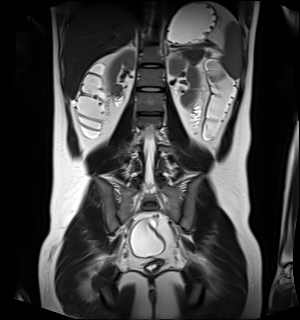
Bowel MRI (enterography), T2-weighted, coronal plane.
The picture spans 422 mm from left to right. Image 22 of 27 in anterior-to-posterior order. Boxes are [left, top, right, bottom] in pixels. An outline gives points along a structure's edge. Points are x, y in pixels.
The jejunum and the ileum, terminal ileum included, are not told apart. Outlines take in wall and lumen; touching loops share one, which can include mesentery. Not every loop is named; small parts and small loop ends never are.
Stomach: box [165, 1, 217, 45].
The small intestine (jejunum and ileum) occupies box [190, 102, 201, 126].
The ascending colon is seen at box [72, 62, 105, 138].
The descending colon lies at outline 214,52 220,52 222,54 218,58 218,60 230,76 235,80 236,92 216,135 211,140 206,141 201,136 201,126 204,119 204,111 210,91 206,79 206,73 203,68 203,62 205,59 209,58.
The sigmoid colon occupies outline 146,216 152,217 157,221 157,226 155,228 153,228 148,224 145,219.
Rectum: box [129, 219, 166, 273].